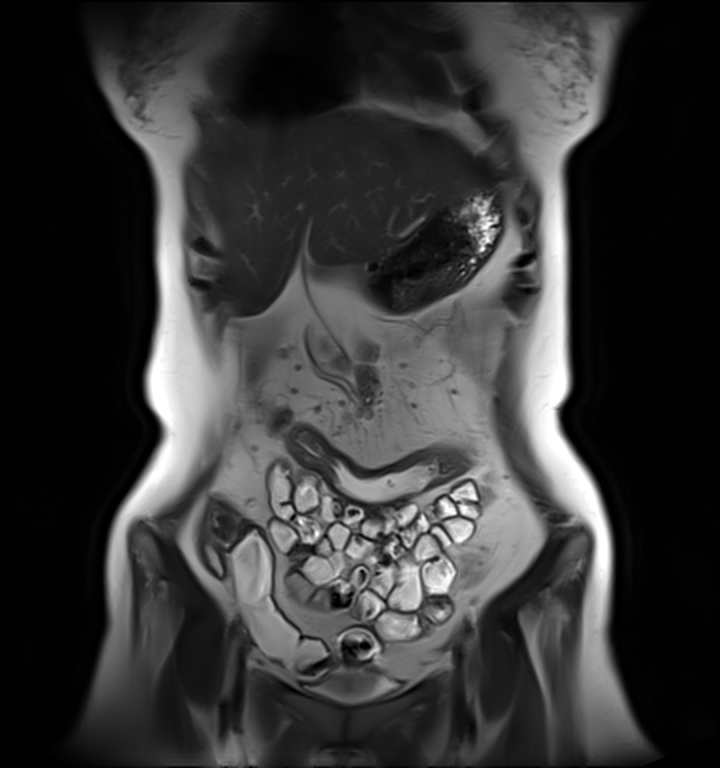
Magnetic resonance enterography at 3 T, coronal T2 HASTE.
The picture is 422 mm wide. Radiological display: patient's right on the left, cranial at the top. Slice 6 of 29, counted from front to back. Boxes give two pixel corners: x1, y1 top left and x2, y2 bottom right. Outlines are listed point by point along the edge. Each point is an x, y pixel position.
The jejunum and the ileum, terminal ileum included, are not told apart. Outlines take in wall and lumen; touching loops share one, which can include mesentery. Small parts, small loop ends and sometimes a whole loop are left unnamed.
This slice shows the stomach, the jejunum/ileum on both sides of the midline, the cecum to the right of the midline, the ascending colon to the right of the midline and the transverse colon on both sides of the midline.
Gastrointestinal tract on this slice:
- Stomach: outline 478,188 493,188 503,196 505,231 501,245 477,273 459,291 423,311 384,313 374,307 362,291 360,266 388,242 407,236 424,220
- Jejunum/ileum: outline 252,522 265,530 275,558 273,601 304,636 319,636 331,646 335,669 327,679 317,683 296,681 279,661 264,657 242,627 230,548; outline 276,456 289,460 292,474 305,470 319,476 329,491 344,502 363,506 368,518 381,518 380,508 402,502 425,506 462,478 471,478 480,492 485,490 489,499 473,526 475,535 463,545 443,550 455,564 455,577 449,586 455,615 415,641 384,645 379,657 365,667 342,667 334,651 336,636 342,628 356,623 352,616 347,611 306,609 292,601 284,587 284,570 292,562 274,545 268,531 266,518 272,512 264,491 264,472
- Cecum: outline 198,532 225,554 225,577 221,581 206,573 196,557
- Ascending colon: outline 210,496 231,502 237,513 251,522 227,553 200,531
- Transverse colon: outline 280,406 291,410 294,420 309,422 334,448 360,466 387,464 434,442 445,442 463,452 471,467 451,481 395,505 364,507 344,501 330,491 325,479 298,465 283,437 268,435 270,414